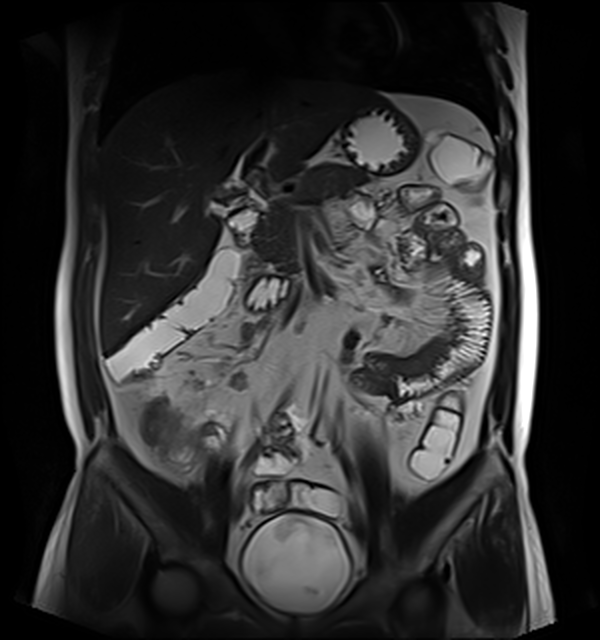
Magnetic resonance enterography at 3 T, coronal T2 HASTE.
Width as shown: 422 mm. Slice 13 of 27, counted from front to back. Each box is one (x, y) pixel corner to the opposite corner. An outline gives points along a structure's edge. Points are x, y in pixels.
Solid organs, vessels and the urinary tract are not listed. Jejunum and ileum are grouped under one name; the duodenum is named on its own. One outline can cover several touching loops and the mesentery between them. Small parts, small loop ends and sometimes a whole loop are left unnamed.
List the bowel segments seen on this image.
This slice shows the stomach on the patient's left, the duodenum, the small bowel on both sides of the midline, the appendix on the patient's right, the cecum on the patient's right, the ascending colon on the patient's right, the transverse colon on the patient's left, the descending colon on the patient's left and the sigmoid colon.
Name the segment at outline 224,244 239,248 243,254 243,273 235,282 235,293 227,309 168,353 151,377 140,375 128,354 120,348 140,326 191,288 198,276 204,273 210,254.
Ascending colon.
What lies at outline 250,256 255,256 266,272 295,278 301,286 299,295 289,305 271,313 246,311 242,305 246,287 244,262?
Duodenum.
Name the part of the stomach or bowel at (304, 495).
Sigmoid colon.
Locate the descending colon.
Box (418, 388) to (465, 457); box (428, 138) to (493, 193).
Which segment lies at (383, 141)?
Stomach.